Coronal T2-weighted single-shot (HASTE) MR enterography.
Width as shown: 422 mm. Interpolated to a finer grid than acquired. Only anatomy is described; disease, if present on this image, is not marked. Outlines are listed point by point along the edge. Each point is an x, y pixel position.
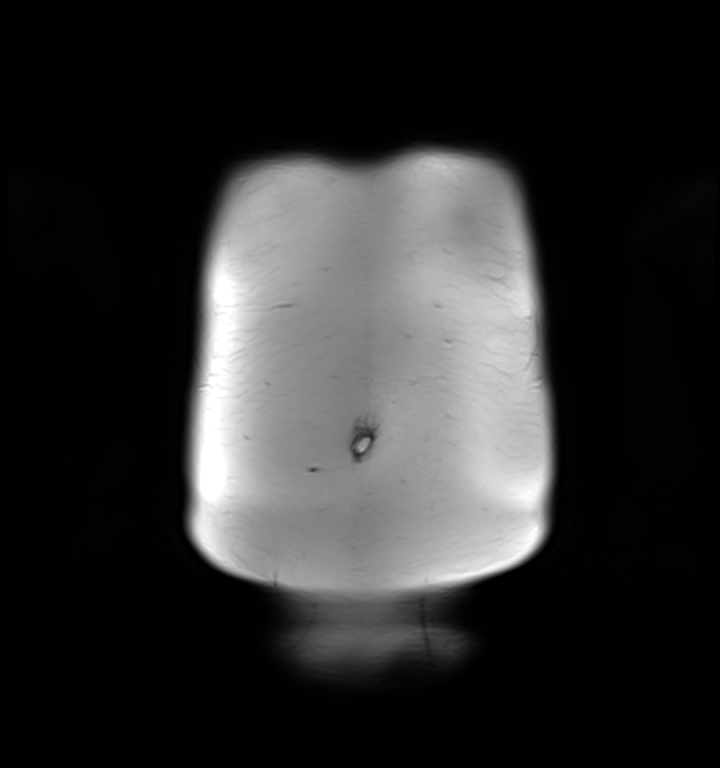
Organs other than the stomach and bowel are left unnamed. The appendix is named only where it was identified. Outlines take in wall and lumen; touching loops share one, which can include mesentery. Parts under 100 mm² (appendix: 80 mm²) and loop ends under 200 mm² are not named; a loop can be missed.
None of the segments from stomach to rectum is seen here.